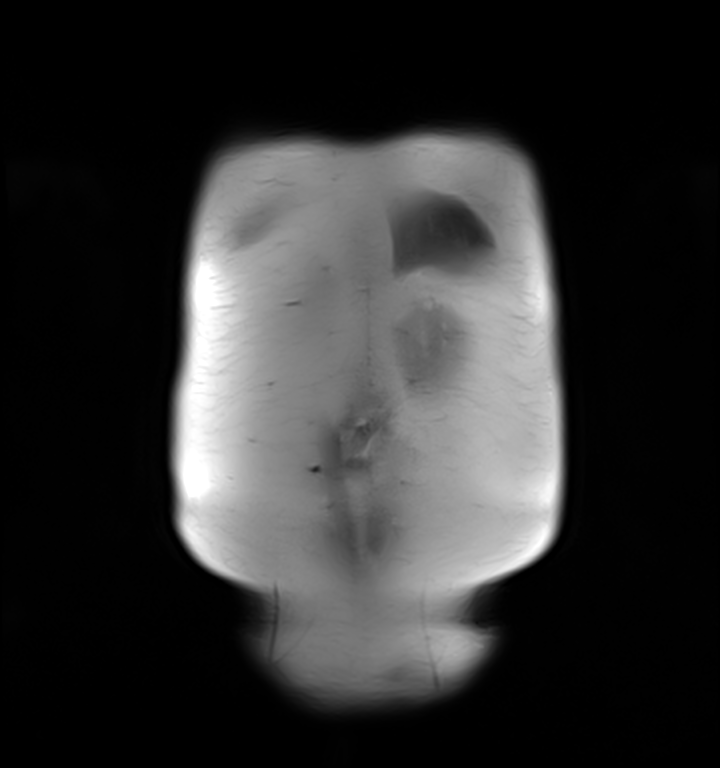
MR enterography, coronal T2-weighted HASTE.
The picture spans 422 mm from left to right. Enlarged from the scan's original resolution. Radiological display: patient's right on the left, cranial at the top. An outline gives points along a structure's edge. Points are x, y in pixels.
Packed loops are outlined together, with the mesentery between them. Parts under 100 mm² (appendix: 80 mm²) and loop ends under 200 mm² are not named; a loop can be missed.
None of the segments from stomach to rectum is seen here.